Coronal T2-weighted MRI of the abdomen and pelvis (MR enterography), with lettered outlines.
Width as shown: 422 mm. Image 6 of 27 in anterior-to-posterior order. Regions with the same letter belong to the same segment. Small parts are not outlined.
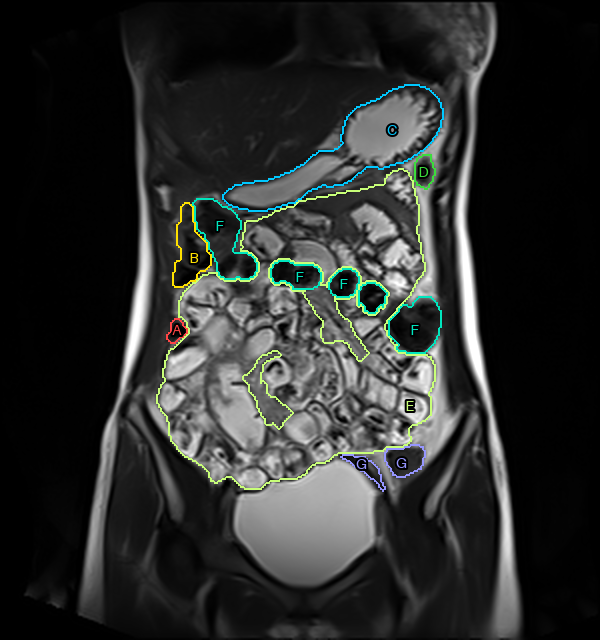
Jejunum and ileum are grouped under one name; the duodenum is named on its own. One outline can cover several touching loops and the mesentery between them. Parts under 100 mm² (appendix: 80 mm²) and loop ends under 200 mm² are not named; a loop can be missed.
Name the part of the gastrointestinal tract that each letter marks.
A: cecum
B: ascending colon
C: stomach
D: descending colon
E: small intestine
F: transverse colon
G: sigmoid colon